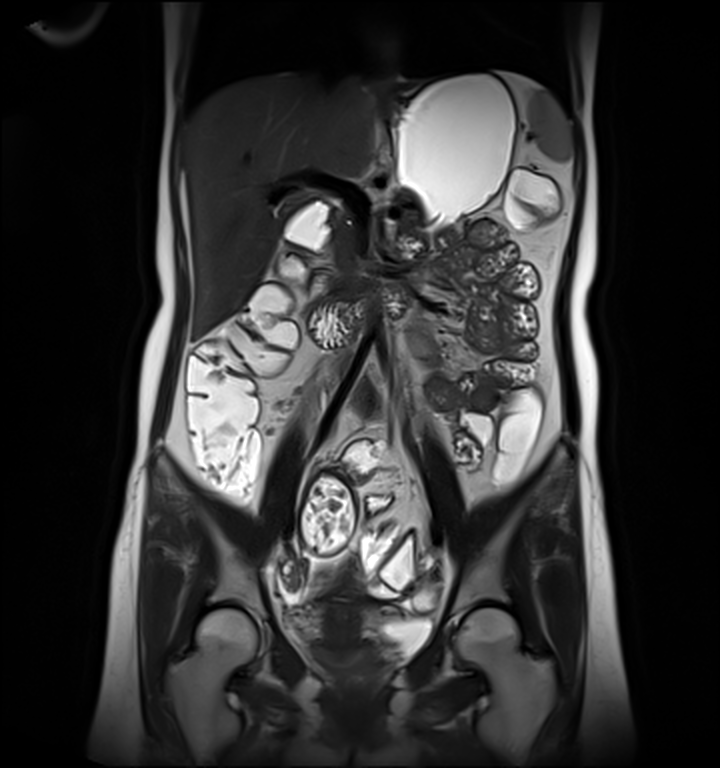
Magnetic resonance enterography at 3 T, coronal T2 HASTE.
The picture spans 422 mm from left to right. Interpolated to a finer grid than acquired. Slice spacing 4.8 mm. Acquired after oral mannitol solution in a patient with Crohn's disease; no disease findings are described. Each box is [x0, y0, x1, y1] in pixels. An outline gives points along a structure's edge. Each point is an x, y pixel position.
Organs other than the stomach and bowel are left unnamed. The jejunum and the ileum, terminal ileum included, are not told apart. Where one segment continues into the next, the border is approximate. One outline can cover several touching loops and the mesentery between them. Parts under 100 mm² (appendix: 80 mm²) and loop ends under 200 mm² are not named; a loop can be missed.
The slice passes through the stomach on both sides, the duodenum on both sides, the jejunum/ileum on both sides, the cecum on the right side, the ascending colon on the right side, the transverse colon on the left side, the descending colon on the left side and the sigmoid colon.
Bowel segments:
- Stomach: box [274, 244, 315, 287]; box [388, 72, 519, 233]
- Duodenum: box [282, 198, 331, 253]; outline 382,280 395,282 405,294 407,311 403,317 390,323 384,317 380,302 376,301 367,304 361,331 351,345 339,351 324,351 308,337 304,316 314,302 367,300 378,291; box [390, 230, 427, 261]
- Jejunum/ileum: box [298, 468, 359, 557]; outline 388,518 395,520 397,531 387,546 377,579 370,581 362,571 358,536 362,530 379,526; outline 482,216 499,222 519,244 521,257 539,270 541,293 535,300 539,357 535,381 512,387 503,394 491,443 485,448 479,469 470,473 454,463 450,428 436,415 426,397 426,372 408,349 406,338 414,316 421,314 431,324 441,350 443,371 448,376 457,378 462,372 477,370 486,359 472,351 455,329 442,329 434,307 438,294 424,287 420,267 420,254 428,251 428,236 434,230
- Cecum: outline 198,466 206,470 237,468 255,476 255,495 251,503 244,507 235,497 216,489
- Ascending colon: box [184, 280, 301, 477]
- Transverse colon: outline 518,166 547,174 555,180 550,179 535,192 533,205 545,221 527,231 514,229 502,213 502,196 508,176
- Descending colon: box [498, 386, 547, 455]; outline 550,180 557,182 563,203 555,217 544,219 534,205 534,198
- Sigmoid colon: box [336, 438, 385, 485]; box [364, 490, 397, 521]; outline 408,528 417,530 419,577 407,591 394,593 378,581 378,576 398,536; box [490, 450, 531, 487]